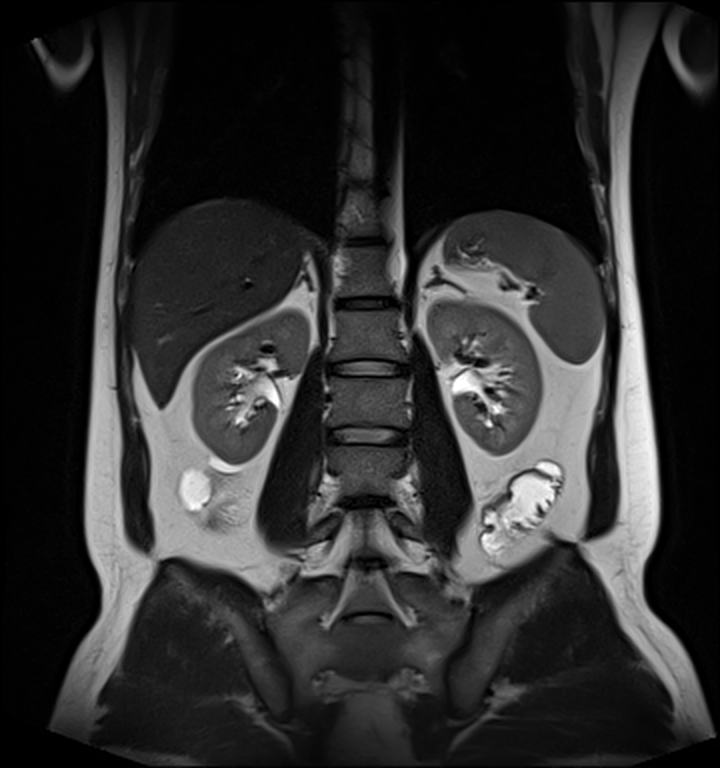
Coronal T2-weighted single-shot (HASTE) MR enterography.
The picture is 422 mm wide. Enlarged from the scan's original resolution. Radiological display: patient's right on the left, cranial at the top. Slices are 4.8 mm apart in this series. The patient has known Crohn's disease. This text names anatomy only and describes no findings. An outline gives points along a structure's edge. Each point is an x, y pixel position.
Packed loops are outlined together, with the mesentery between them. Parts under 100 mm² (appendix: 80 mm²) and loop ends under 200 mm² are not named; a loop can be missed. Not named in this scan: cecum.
Bowel segments:
- Small intestine (jejunum and ileum): outline (214, 498) (233, 500) (239, 510) (233, 527) (221, 535) (204, 525) (204, 518) (212, 507) (208, 504)
- Ascending colon: outline (210, 454) (239, 466) (239, 473) (230, 475) (215, 490) (205, 509) (184, 513) (186, 510) (180, 509) (184, 506) (176, 495) (180, 472) (203, 462)
- Descending colon: outline (542, 458) (563, 466) (561, 493) (537, 527) (488, 555) (478, 543) (482, 506) (504, 491) (510, 476)